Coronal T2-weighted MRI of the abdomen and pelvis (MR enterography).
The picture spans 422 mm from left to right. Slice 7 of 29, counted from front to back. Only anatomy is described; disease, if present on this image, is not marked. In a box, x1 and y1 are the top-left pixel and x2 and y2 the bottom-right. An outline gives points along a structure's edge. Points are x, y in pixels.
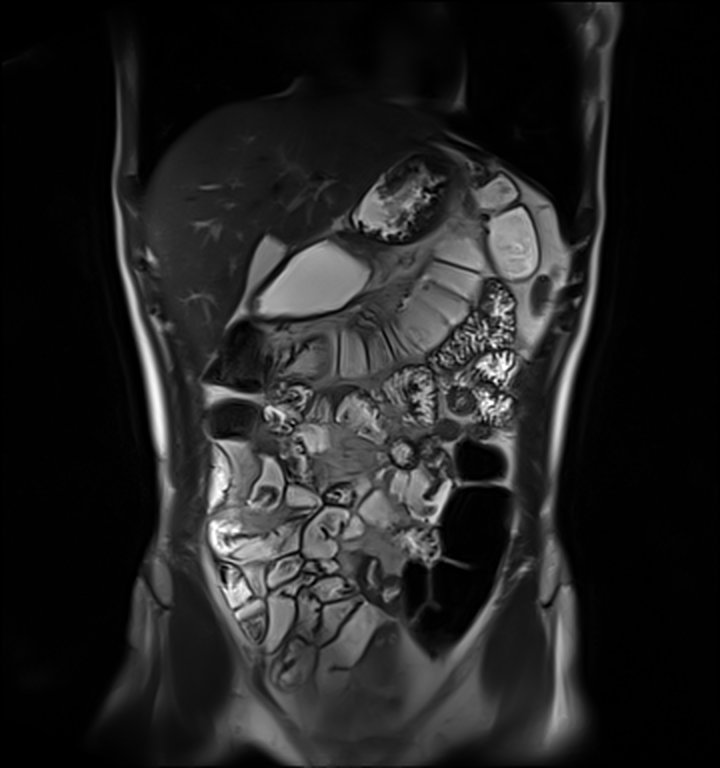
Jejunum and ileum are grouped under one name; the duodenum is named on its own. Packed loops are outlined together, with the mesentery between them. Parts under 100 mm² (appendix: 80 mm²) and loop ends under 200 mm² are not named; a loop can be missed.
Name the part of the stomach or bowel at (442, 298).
Transverse colon.
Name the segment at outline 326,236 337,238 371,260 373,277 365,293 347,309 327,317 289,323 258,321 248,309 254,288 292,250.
Stomach.
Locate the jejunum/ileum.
Outline 484,278 503,280 517,300 517,351 521,363 511,386 515,398 513,425 507,431 496,431 483,443 462,437 445,444 453,458 457,485 437,522 441,551 435,561 424,563 410,557 387,531 377,527 368,527 357,541 343,546 339,557 346,570 350,569 350,552 363,552 381,562 386,576 399,578 397,605 403,615 377,610 380,622 393,622 399,630 395,655 389,661 366,657 351,671 339,675 318,669 305,683 282,689 274,681 274,656 242,633 220,593 220,580 206,541 204,482 208,436 202,427 202,416 218,400 261,400 284,371 292,344 310,336 325,336 329,352 327,375 316,379 314,388 373,390 394,368 421,364 468,319 480,297, minus the area inside outline 440,400 443,400 443,403 445,404 445,407 447,408 447,411 452,416 455,416 455,417 450,417 449,415 442,415 440,413, outline 384,408 397,408 399,421 404,426 419,426 429,428 429,431 415,439 390,435, outline 332,424 345,426 379,450 379,463 369,475 339,481 328,481 320,475 316,458 330,447, outline 224,440 251,444 257,475 243,503 252,512 275,512 283,508 287,515 275,527 263,533 248,533 239,519 224,513 232,485 232,460 220,445 and outline 396,508 399,508 400,510 403,510 403,513 405,514 405,517 407,518 407,521 404,521 403,519 400,519 400,516 396,513; box x1=348 y1=308 x2=379 y2=333.
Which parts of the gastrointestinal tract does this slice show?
Seen on this image: the stomach on both sides of the midline, the jejunum/ileum on both sides of the midline, the transverse colon on both sides of the midline, the descending colon on the patient's left and the sigmoid colon on the patient's left.